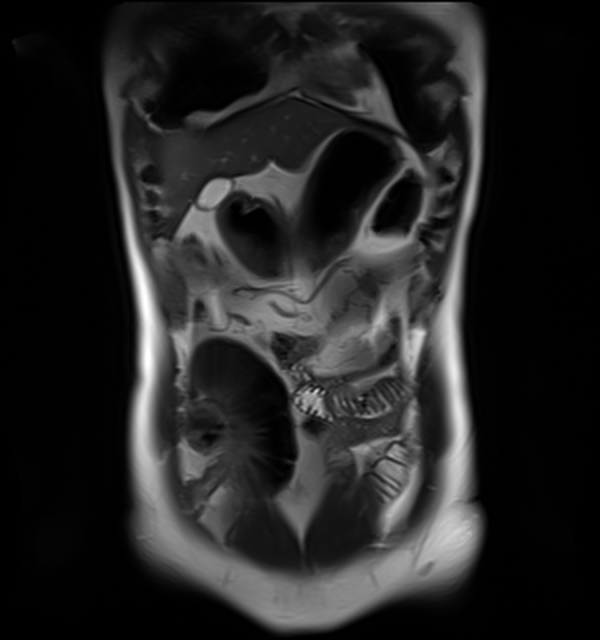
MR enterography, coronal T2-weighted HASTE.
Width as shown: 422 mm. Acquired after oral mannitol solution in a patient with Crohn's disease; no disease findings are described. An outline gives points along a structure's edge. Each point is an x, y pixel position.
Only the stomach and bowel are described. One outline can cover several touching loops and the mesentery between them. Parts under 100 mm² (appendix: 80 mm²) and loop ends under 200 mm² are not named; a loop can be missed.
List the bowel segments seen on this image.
This slice shows the stomach on both sides of the midline, the jejunum/ileum on both sides of the midline and the transverse colon.
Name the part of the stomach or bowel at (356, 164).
Stomach.
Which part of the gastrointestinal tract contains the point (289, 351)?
Transverse colon.
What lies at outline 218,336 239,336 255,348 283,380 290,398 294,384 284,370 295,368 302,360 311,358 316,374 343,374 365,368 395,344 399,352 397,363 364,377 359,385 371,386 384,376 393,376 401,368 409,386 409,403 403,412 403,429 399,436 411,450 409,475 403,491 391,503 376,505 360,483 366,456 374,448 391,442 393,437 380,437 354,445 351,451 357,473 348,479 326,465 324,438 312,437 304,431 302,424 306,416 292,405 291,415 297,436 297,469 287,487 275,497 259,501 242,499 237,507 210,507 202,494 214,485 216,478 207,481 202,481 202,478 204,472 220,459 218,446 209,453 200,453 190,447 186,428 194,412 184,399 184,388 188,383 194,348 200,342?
Jejunum/ileum.